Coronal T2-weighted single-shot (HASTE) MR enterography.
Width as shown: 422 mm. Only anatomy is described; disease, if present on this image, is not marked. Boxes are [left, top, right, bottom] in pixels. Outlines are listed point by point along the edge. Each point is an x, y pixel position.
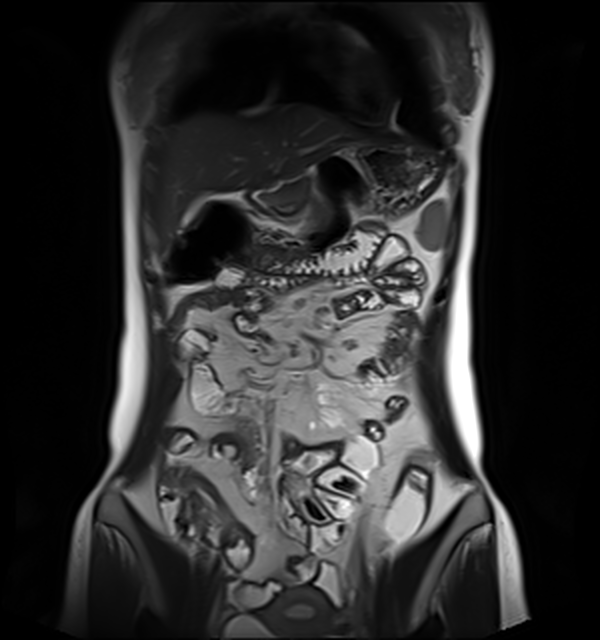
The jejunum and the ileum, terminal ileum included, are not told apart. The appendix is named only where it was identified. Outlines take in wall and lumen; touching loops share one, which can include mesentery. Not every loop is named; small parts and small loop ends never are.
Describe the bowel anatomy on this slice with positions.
The slice passes through the stomach on both sides, the small bowel on both sides, the cecum on the right side, the transverse colon on both sides, the descending colon on the left side and the sigmoid colon.
The stomach appears in 2 parts: box [246, 164, 317, 227]; box [356, 140, 447, 215].
The small bowel lies in 6 separate regions: box [168, 426, 199, 455]; outline 366,222 381,224 388,232 403,236 427,274 423,301 417,308 419,329 411,338 407,363 397,375 362,379 356,375 356,366 362,360 382,353 388,326 400,309 399,305 358,311 345,319 334,315 334,298 360,288 371,290 374,287 365,279 348,279 343,287 338,287 331,279 316,279 289,293 270,293 271,307 259,314 257,325 273,338 271,345 258,345 234,329 230,318 238,310 233,305 222,305 211,311 196,307 187,314 183,325 178,327 174,323 172,316 178,300 186,294 213,286 224,266 257,270 272,256 319,254 326,246 343,242 358,224; outline 186,328 201,328 215,334 205,361 215,370 223,391 239,398 235,413 204,415 192,407 188,399 188,362 178,357 176,349 176,340; outline 184,466 191,466 207,476 217,486 233,515 255,534 253,561 239,577 256,582 277,578 283,582 285,591 267,607 244,609 234,605 226,595 226,578 198,561 194,540 180,529 180,516 188,511; outline 242,424 259,434 263,446 263,477 251,493 246,491 240,470 235,465 227,459 214,459 208,455 208,440 212,436; outline 394,394 405,396 409,405 397,421 385,426 385,437 379,442 381,463 355,504 341,543 323,555 314,555 315,573 305,583 298,583 290,571 290,558 294,554 305,554 306,548 284,531 278,493 278,478 284,471 280,465 282,434 291,434 306,446 361,434 364,420 384,421 384,402.
The cecum occupies box [156, 466, 183, 535].
The transverse colon occupies outline 328,156 345,160 367,184 369,203 360,205 349,198 351,227 341,239 326,245 319,253 272,255 257,269 224,265 215,279 203,283 170,285 166,281 164,260 174,238 194,219 202,204 212,198 237,202 256,226 279,230 303,244 320,215 320,190 316,187 316,180 320,162.
The descending colon lies at box [400, 450, 433, 491].
Sigmoid colon, 2 separate parts: box [310, 560, 345, 607]; box [382, 476, 433, 547].